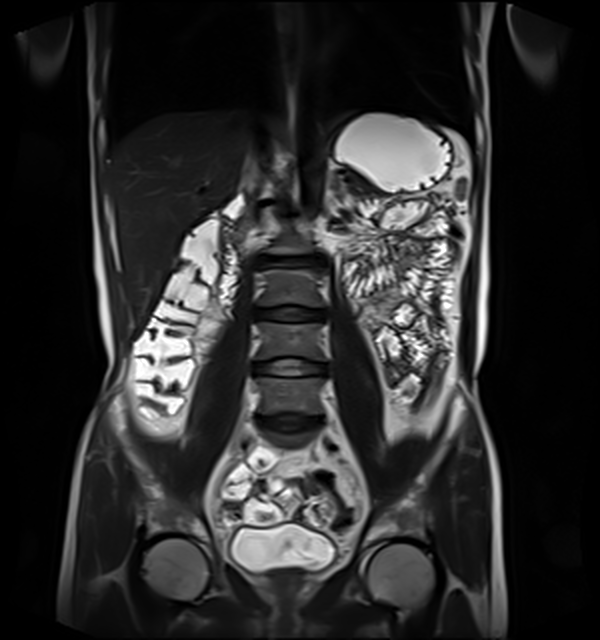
Coronal T2-weighted MRI of the abdomen and pelvis (MR enterography).
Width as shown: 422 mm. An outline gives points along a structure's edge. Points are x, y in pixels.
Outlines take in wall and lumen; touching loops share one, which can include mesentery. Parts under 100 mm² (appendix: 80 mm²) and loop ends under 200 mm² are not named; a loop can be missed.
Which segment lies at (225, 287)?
Duodenum.
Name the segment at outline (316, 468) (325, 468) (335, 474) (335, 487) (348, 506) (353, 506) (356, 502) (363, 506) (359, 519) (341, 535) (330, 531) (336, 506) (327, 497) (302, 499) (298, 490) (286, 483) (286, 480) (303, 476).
Sigmoid colon.
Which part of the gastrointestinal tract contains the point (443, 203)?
Descending colon.
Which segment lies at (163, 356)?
Ascending colon.
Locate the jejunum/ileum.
Outline (256, 444) (267, 446) (279, 458) (268, 476) (283, 478) (288, 486) (297, 490) (302, 500) (327, 498) (331, 502) (333, 513) (325, 525) (312, 529) (288, 521) (273, 527) (226, 529) (216, 521) (220, 507) (218, 492) (226, 472) (243, 460); outline (428, 192) (427, 197) (435, 202) (435, 207) (451, 216) (449, 235) (459, 244) (459, 257) (453, 266) (455, 299) (453, 307) (445, 314) (451, 343) (449, 349) (440, 345) (433, 352) (427, 367) (419, 374) (419, 391) (415, 399) (411, 403) (398, 403) (384, 381) (382, 364) (372, 340) (344, 293) (340, 262) (354, 239) (350, 231) (354, 198) (411, 198).
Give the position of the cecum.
Outline (138, 384) (148, 394) (154, 390) (181, 392) (185, 403) (175, 415) (146, 419) (138, 411).
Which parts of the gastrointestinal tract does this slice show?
The slice passes through the stomach to the left of the midline, the duodenum to the right of the midline, the jejunum/ileum on both sides of the midline, the cecum to the right of the midline, the ascending colon to the right of the midline, the descending colon to the left of the midline and the sigmoid colon.